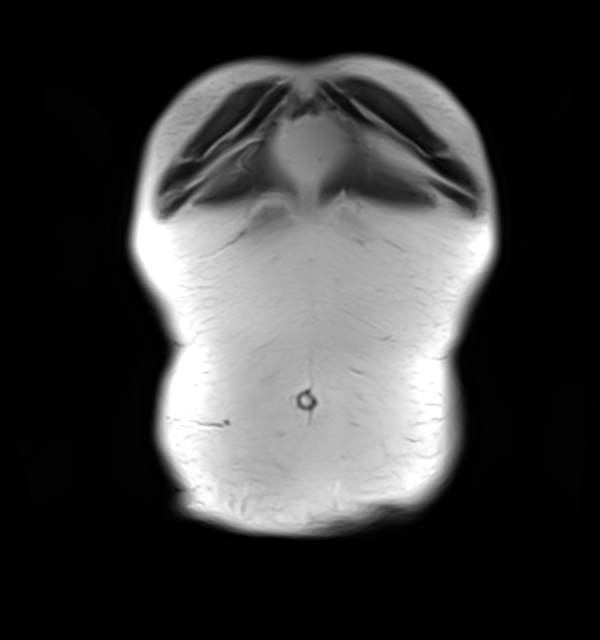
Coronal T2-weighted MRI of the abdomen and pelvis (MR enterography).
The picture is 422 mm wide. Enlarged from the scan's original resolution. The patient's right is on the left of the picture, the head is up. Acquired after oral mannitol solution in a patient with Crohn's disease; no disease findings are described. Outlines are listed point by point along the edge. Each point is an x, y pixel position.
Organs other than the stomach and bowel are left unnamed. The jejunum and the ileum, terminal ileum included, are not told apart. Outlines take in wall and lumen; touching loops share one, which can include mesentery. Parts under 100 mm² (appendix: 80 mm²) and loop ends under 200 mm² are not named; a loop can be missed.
No stomach, small bowel, colon or rectum is identified on this slice.